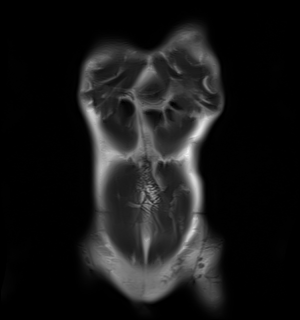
Bowel MRI (enterography), T2-weighted, coronal plane: 7 images, anterior to posterior.
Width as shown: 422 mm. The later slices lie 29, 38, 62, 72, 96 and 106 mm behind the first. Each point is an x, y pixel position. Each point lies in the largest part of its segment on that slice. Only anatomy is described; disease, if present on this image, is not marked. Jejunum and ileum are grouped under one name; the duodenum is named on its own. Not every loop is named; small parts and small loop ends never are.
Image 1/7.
Stomach (154, 90), small intestine (jejunum and ileum) (153, 197), transverse colon (154, 117), sigmoid colon (185, 224).
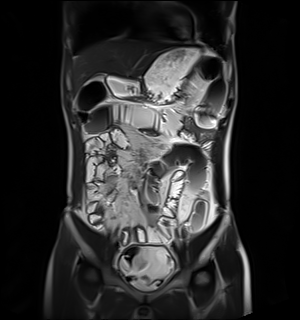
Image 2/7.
Stomach (161, 84), small intestine (jejunum and ileum) (104, 136), transverse colon (94, 116), descending colon (206, 115), sigmoid colon (191, 155).
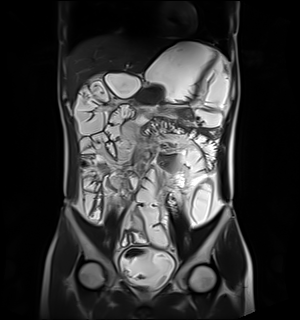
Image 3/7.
Stomach (179, 69), small intestine (jejunum and ileum) (97, 213), ascending colon (97, 87), transverse colon (91, 116), descending colon (210, 114), sigmoid colon (148, 209).
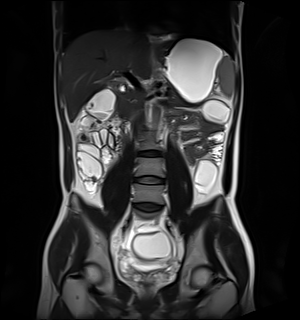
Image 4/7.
Stomach (190, 65), duodenum (127, 126), small intestine (jejunum and ileum) (219, 137), cecum (91, 186), ascending colon (88, 157), transverse colon (86, 123), descending colon (206, 173), sigmoid colon (151, 243).
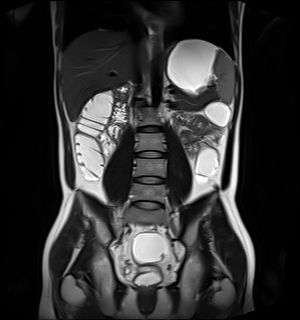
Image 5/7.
Stomach (189, 66), duodenum (120, 116), small intestine (jejunum and ileum) (209, 137), ascending colon (93, 118), descending colon (207, 161), sigmoid colon (153, 245), rectum (149, 274).
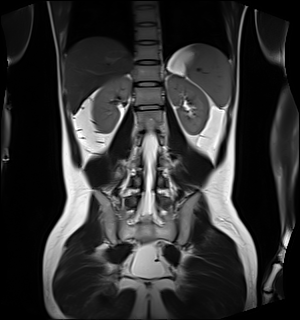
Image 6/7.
Stomach (177, 64), ascending colon (93, 141), descending colon (208, 139), rectum (145, 264).
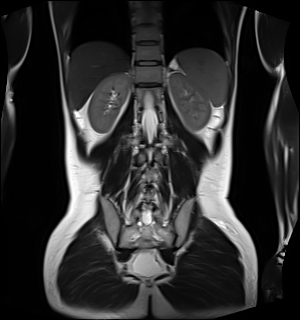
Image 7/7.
Ascending colon (92, 135), descending colon (214, 122), rectum (145, 264).
In order along the tract: stomach on images 1, 2, 3, 4, 5 and 6; duodenum on images 4 and 5; small intestine (jejunum and ileum) on images 1, 2, 3, 4 and 5; cecum on image 4; ascending colon on images 3, 4, 5, 6 and 7; transverse colon on images 1, 2, 3 and 4; descending colon on images 2, 3, 4, 5, 6 and 7; sigmoid colon on images 1, 2, 3, 4 and 5; rectum on images 5, 6 and 7.